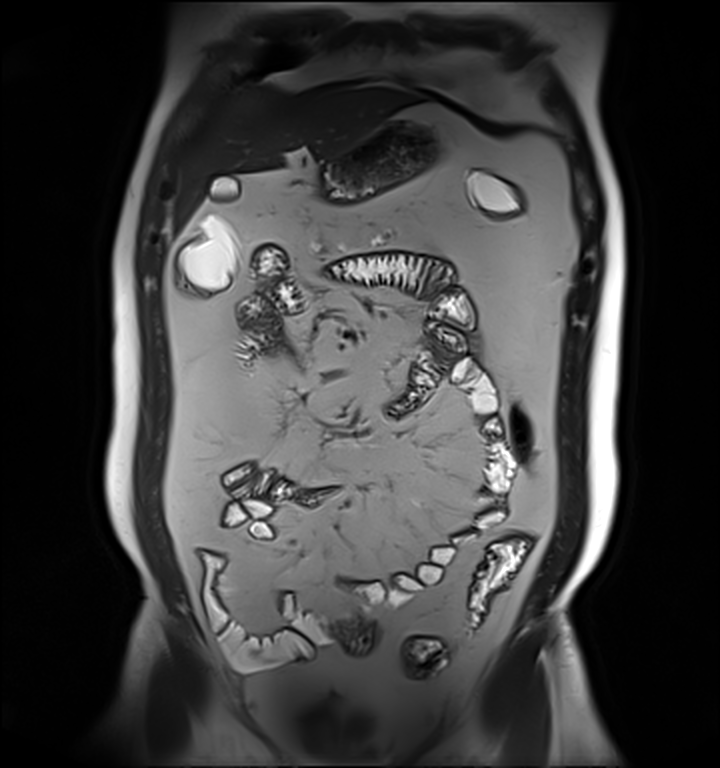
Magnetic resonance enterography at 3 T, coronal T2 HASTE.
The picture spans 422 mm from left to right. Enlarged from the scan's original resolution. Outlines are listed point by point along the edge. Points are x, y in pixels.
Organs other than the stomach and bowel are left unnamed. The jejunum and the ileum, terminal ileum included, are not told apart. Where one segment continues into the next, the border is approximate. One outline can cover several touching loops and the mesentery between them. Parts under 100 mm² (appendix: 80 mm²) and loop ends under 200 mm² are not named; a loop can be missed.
Stomach: outline 394,120 409,120 433,130 443,148 441,159 419,177 363,203 326,203 318,195 320,166.
The jejunum/ileum appears in 4 parts: outline 196,548 227,554 229,563 219,578 219,593 229,613 248,632 269,634 285,626 276,609 276,594 278,590 293,590 300,608 311,610 328,622 337,622 327,626 337,643 322,647 311,661 294,661 251,675 230,671 206,625 198,595 202,566 194,555; outline 242,460 257,460 262,468 277,468 300,486 339,484 341,489 315,509 291,501 280,503 269,518 277,537 273,541 258,541 248,535 245,525 224,529 218,523 220,510 230,499 218,478; outline 264,242 275,242 289,254 289,273 309,298 301,313 283,316 287,339 301,361 260,355 253,365 244,367 234,355 240,337 234,308 256,289 250,258 254,248; outline 372,250 435,254 449,258 457,266 459,283 469,292 479,312 477,331 483,340 485,369 499,390 509,451 519,458 509,492 509,517 477,539 460,543 443,579 401,607 370,607 355,593 340,589 336,578 379,578 385,582 394,572 411,572 426,559 434,544 445,542 452,532 469,526 472,516 482,507 476,492 484,481 486,448 466,394 447,379 423,407 407,417 392,421 382,415 382,404 399,396 406,387 410,362 420,351 428,304 395,287 360,287 320,275 324,264 340,256.
The ascending colon lies at outline 198,232 213,238 233,268 233,279 219,293 188,297 174,285 174,254 184,240.
The transverse colon appears in 2 parts: outline 206,214 215,214 231,226 239,244 237,271 214,238 200,225; outline 468,168 487,168 515,182 525,192 527,211 507,221 492,221 482,215 466,197 464,172.
The descending colon lies in 2 separate regions: outline 514,400 521,400 533,414 537,455 531,467 524,467 520,458 510,451 506,418; outline 510,530 533,530 537,534 535,549 524,553 510,545 506,541.
The sigmoid colon lies in 3 separate regions: outline 356,608 363,610 364,618 377,618 383,624 383,641 367,657 348,657 328,629 330,624 351,620; outline 414,634 431,634 447,640 453,646 449,665 432,671 425,679 410,679 402,669 400,644; outline 496,538 503,538 512,548 529,554 529,557 511,587 493,598 487,619 475,631 470,631 466,625 468,584 484,555 484,546.